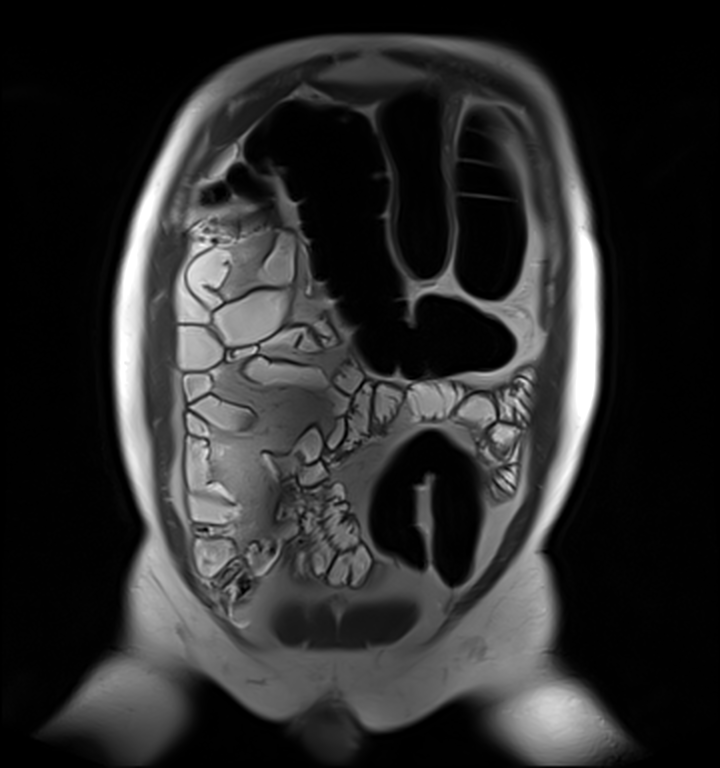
Coronal T2-weighted single-shot (HASTE) MR enterography.
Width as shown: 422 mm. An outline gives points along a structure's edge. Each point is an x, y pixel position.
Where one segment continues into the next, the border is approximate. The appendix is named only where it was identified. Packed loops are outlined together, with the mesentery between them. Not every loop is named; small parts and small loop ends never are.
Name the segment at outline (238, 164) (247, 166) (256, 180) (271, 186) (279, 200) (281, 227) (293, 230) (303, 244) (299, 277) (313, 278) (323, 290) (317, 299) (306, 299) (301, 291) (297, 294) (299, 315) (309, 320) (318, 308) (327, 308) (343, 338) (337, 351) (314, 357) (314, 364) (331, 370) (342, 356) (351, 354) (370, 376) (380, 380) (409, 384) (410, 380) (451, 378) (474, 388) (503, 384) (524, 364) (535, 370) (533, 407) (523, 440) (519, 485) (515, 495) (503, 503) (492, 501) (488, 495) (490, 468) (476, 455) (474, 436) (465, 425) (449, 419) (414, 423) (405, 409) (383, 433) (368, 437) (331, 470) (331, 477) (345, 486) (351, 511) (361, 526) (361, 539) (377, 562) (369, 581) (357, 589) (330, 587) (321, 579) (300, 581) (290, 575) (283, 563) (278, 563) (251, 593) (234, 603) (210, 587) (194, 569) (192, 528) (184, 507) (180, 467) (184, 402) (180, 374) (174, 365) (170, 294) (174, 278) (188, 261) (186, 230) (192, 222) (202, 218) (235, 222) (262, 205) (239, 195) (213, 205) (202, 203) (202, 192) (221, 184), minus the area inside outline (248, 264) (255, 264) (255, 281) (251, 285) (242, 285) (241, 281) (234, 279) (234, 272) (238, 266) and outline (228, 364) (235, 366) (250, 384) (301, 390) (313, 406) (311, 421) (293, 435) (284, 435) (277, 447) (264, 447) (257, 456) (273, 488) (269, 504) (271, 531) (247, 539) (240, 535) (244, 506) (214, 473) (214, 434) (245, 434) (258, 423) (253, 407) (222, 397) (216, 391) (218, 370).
Small intestine.
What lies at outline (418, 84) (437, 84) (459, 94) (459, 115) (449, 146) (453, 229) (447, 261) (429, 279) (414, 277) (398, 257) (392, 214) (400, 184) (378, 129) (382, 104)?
Stomach.
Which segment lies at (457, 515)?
Sigmoid colon.
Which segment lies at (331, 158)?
Transverse colon.
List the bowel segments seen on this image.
Seen on this image: the stomach, the small intestine on both sides of the midline, the transverse colon on both sides of the midline and the sigmoid colon.